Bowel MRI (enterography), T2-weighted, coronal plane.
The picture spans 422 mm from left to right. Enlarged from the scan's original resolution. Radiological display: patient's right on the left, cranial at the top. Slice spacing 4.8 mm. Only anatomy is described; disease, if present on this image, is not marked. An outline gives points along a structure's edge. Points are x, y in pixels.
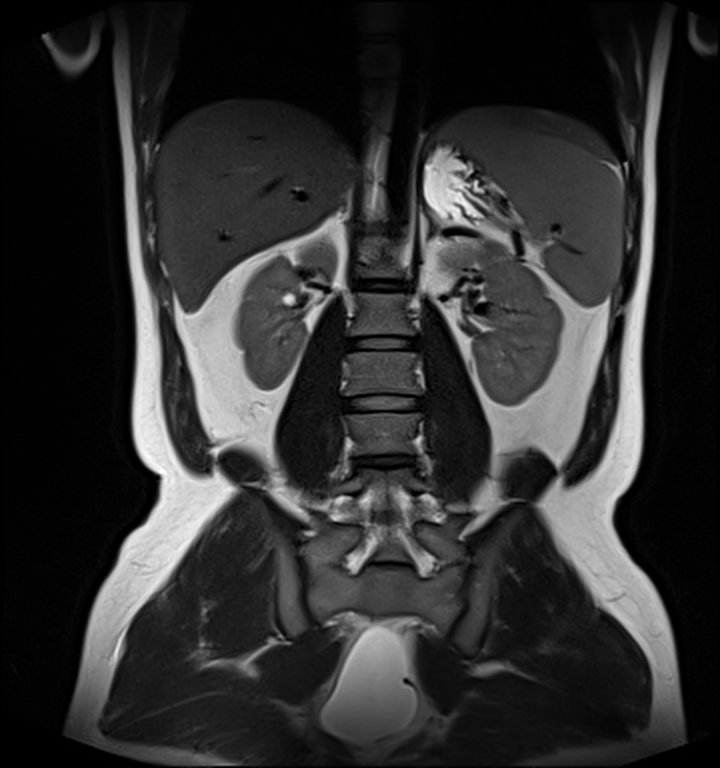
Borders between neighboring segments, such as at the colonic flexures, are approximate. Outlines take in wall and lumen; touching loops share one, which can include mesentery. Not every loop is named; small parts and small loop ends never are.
The slice passes through the stomach on the left side, the sigmoid colon and the rectum.
{"stomach": "outline (440, 140) (459, 144) (479, 164) (483, 177) (495, 186) (485, 196) (483, 219) (465, 223) (442, 221) (422, 203) (418, 193) (420, 164) (428, 148)", "sigmoid colon": "outline (372, 626) (387, 626) (407, 638) (415, 670) (411, 681) (406, 681) (377, 647) (356, 639) (362, 630)", "rectum": "outline (356, 640) (377, 648) (419, 694) (413, 723) (403, 733) (367, 747) (344, 743) (328, 735) (318, 723) (318, 712)"}